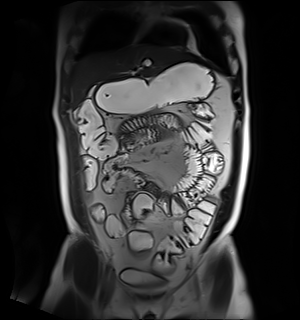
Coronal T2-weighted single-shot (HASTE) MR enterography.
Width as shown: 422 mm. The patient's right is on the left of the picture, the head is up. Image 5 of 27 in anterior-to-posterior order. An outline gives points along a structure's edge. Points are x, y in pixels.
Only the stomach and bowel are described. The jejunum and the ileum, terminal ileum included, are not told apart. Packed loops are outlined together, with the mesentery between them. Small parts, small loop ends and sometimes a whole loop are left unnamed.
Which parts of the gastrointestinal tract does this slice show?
Seen on this image: the stomach on both sides of the midline, the jejunum/ileum on both sides of the midline, the transverse colon on both sides of the midline, the descending colon on the patient's left and the sigmoid colon on both sides of the midline.
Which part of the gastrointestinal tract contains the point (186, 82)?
Stomach.
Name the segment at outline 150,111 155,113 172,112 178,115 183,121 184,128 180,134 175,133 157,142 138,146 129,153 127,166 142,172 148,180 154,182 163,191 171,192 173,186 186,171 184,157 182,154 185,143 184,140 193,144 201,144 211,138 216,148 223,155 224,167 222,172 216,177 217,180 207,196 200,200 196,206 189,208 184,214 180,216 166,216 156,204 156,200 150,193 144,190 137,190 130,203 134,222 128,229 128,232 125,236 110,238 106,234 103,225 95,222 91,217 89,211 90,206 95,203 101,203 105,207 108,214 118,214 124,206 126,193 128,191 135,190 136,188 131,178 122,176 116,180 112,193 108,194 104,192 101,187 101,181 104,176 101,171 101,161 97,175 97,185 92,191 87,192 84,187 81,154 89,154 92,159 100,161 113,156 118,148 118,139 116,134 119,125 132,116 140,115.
Jejunum/ileum.
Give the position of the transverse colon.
Outline 87,97 93,101 95,107 103,117 106,130 115,134 117,139 117,148 113,155 110,155 102,160 94,159 89,153 85,152 81,145 80,135 77,130 77,125 80,124 73,117 74,110 82,104; outline 203,101 210,105 215,114 215,117 212,121 212,136 201,143 189,142 181,135 182,131 195,119 195,117 187,107 187,103 197,103.